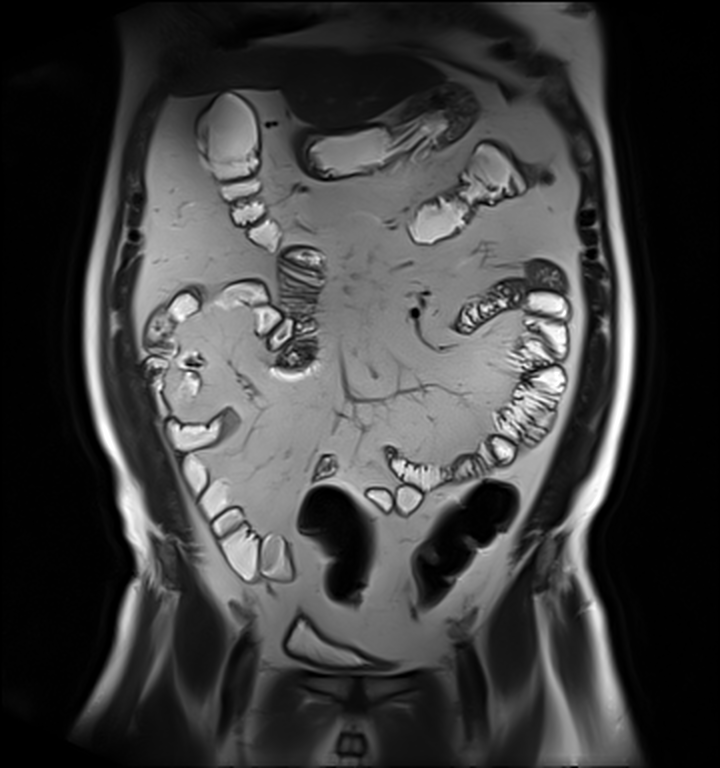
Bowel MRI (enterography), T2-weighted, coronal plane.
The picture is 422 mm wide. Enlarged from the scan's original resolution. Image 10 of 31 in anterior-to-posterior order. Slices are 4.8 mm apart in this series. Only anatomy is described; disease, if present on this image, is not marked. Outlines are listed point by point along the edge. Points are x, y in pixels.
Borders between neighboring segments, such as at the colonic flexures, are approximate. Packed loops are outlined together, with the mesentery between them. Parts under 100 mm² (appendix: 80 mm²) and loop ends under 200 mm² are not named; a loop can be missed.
Seen on this image: the stomach on both sides of the midline, the small intestine on both sides of the midline, the transverse colon on both sides of the midline and the sigmoid colon on both sides of the midline.
The stomach is seen at outline 446,82 469,90 483,108 473,129 451,149 412,155 355,181 316,181 298,165 294,140 302,130 393,122 402,106 411,104 428,88.
The small intestine appears in 4 parts: outline 186,286 197,286 207,294 203,313 188,315 173,335 181,344 182,354 203,352 205,375 201,393 191,399 182,397 180,366 172,357 165,378 165,401 182,422 207,422 224,406 235,408 241,418 239,429 215,449 198,449 197,457 211,470 214,480 227,480 229,503 241,506 252,530 262,536 275,530 287,538 297,568 295,579 289,583 276,583 267,575 255,583 236,579 216,547 202,512 180,481 176,452 164,429 164,418 154,411 140,379 140,326 156,306; outline 294,244 315,244 325,252 327,285 313,328 323,340 317,356 321,369 286,385 268,373 280,358 252,331 254,316 243,307 222,311 210,294 232,276 255,276 269,288 273,306 278,258; outline 324,456 333,458 337,464 337,471 329,477 314,479 312,466; outline 534,256 553,258 565,268 567,289 563,295 573,306 573,317 567,324 569,353 563,360 569,368 569,379 551,433 511,467 494,469 471,483 424,493 421,507 409,519 402,519 393,511 382,515 362,497 362,490 368,484 393,488 398,483 398,478 384,467 380,455 384,442 395,442 414,462 451,464 460,454 471,452 494,429 492,418 512,393 520,375 506,365 504,354 528,333 522,325 522,314 528,306 519,311 508,309 469,335 458,335 450,318 486,286 521,274 524,264.
The transverse colon appears in 2 parts: outline 220,90 241,92 261,118 259,179 267,202 265,213 277,220 283,230 283,241 275,253 254,245 241,227 232,225 210,170 200,165 196,155 194,116; outline 484,138 503,140 518,160 547,168 553,181 534,185 525,195 497,205 480,205 473,212 467,231 458,233 451,241 416,245 406,231 410,214 432,194 445,192 458,183 456,176 466,163 466,154.
The sigmoid colon lies in 2 separate regions: outline 314,484 345,486 371,514 377,551 367,574 367,589 361,594 365,603 357,607 340,605 324,595 326,564 332,558 320,549 319,541 298,531 302,496; outline 480,480 513,484 519,490 517,515 503,533 492,537 485,547 475,548 473,561 461,572 457,585 429,611 422,611 418,607 420,594 412,554 428,539 428,530 440,508 448,502 461,506 464,492.